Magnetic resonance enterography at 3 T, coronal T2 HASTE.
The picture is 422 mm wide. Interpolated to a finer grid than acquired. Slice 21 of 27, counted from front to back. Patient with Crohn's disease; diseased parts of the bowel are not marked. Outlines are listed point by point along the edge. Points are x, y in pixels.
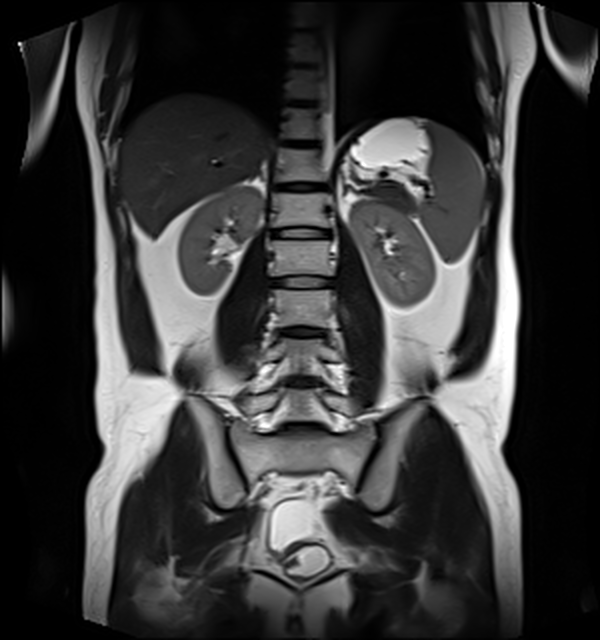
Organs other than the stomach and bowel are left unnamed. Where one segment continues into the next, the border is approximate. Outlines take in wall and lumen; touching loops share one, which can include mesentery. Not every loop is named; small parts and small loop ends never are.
The stomach lies at outline (390, 116) (409, 116) (423, 122) (431, 140) (427, 159) (415, 167) (408, 165) (399, 169) (364, 169) (356, 165) (348, 155) (350, 142) (368, 126).
The rectum is seen at outline (288, 496) (315, 500) (323, 510) (321, 539) (333, 554) (333, 565) (309, 581) (294, 581) (286, 577) (282, 566) (264, 545) (268, 514) (278, 500).